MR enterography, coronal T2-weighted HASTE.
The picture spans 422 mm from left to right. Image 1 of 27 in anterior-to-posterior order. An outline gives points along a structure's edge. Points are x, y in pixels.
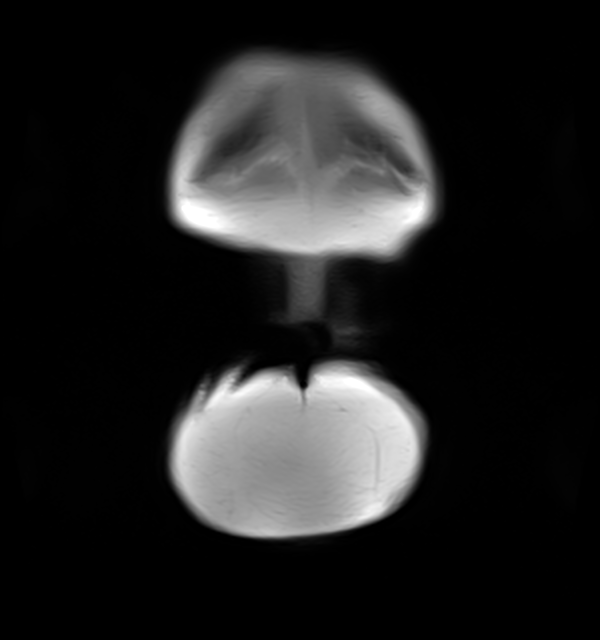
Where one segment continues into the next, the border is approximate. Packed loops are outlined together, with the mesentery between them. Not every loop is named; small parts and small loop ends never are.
No stomach, small bowel, colon or rectum is identified on this slice.